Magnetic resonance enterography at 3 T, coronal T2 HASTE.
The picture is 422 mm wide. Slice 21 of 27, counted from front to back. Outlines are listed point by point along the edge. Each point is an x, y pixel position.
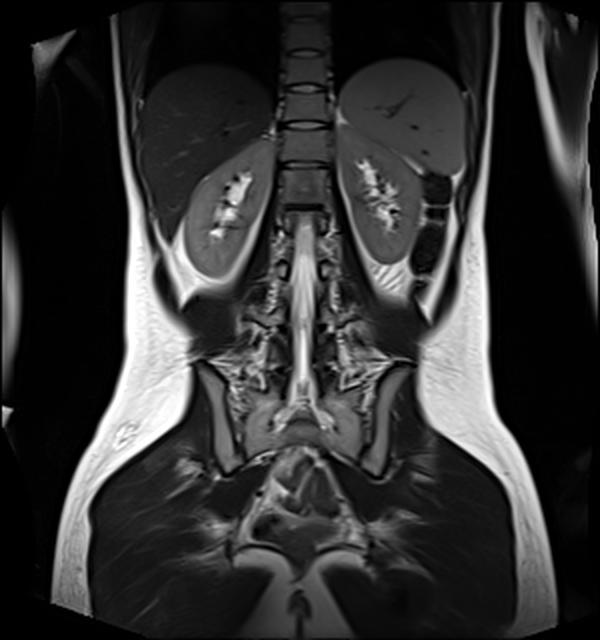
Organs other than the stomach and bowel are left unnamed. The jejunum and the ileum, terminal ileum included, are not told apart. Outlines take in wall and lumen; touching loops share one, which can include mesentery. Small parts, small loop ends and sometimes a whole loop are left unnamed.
Stomach and bowel:
- Small intestine: outline 370,262 375,264 376,270 388,264 395,266 403,274 401,289 397,293 382,291 368,273
- Descending colon: outline 428,170 439,170 451,180 449,223 441,259 433,275 423,278 429,282 429,289 423,292 421,299 412,303 410,280 420,276 412,273 406,256 424,223 424,190 420,185 420,178
- Sigmoid colon: outline 306,454 313,456 314,468 321,466 325,470 333,486 333,495 339,504 339,513 335,517 322,517 317,513 298,517 276,501 276,494 282,491 276,485 276,478 283,476 287,480 292,464
- Rectum: outline 266,510 275,510 288,532 315,540 319,544 313,548 315,559 309,567 294,567 281,549 269,543 260,543 252,537 254,524